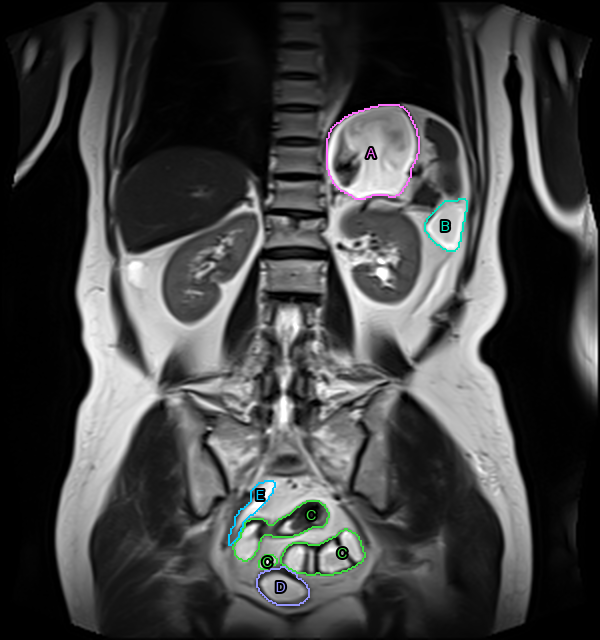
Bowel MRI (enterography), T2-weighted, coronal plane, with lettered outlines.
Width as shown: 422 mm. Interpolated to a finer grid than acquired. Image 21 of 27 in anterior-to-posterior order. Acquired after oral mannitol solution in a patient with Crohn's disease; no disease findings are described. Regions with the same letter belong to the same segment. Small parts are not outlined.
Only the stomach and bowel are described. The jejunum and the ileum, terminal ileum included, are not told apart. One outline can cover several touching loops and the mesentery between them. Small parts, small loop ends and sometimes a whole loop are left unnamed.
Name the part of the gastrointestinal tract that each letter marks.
A: stomach
B: descending colon
C: sigmoid colon
D: rectum
E: small bowel